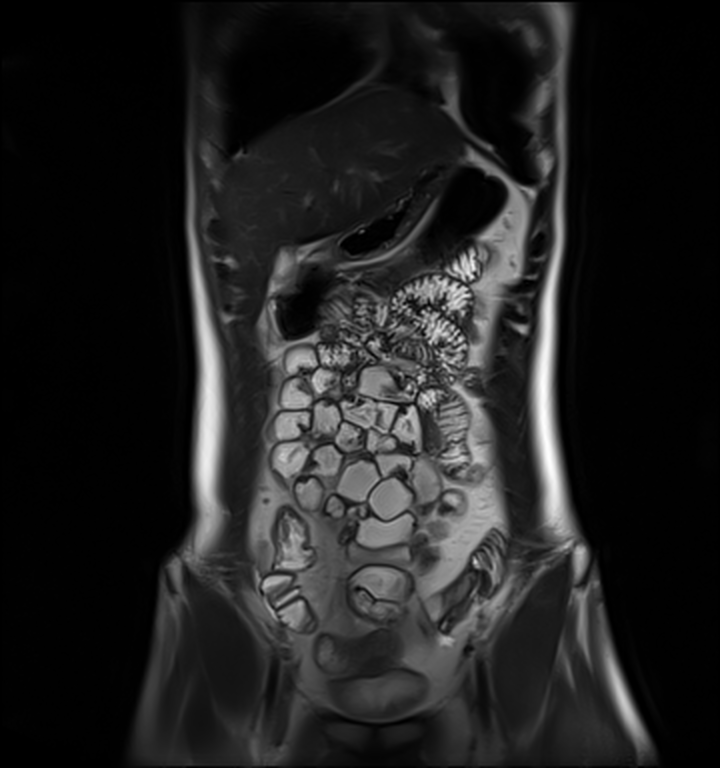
Coronal T2-weighted single-shot (HASTE) MR enterography.
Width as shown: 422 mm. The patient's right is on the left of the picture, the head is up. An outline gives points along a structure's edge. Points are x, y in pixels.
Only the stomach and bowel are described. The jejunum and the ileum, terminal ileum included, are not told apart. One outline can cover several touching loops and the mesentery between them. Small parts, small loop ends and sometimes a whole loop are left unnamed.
This slice shows the stomach, the small intestine on both sides of the midline, the transverse colon on both sides of the midline and the sigmoid colon on the patient's left.
Stomach: outline 438,162 449,164 445,183 421,219 397,245 361,259 336,257 332,251 336,238 391,208 428,166.
The small intestine lies in 2 separate regions: outline 284,504 295,508 305,520 315,550 313,565 300,571 295,580 315,614 317,627 313,633 298,633 278,623 258,591 258,578 274,561 276,550 270,528 276,510; outline 478,242 491,250 491,259 481,277 471,284 477,339 469,346 469,365 479,372 481,393 474,395 461,383 453,389 469,408 467,445 483,468 483,479 475,485 457,486 467,496 465,513 448,519 445,537 433,542 439,550 435,567 427,573 413,572 415,589 403,602 403,615 391,628 401,642 401,653 393,667 377,677 338,679 316,665 314,640 318,634 355,640 376,627 348,607 346,580 360,564 379,562 382,554 366,551 359,559 350,559 338,541 338,524 319,511 300,509 292,490 270,471 268,452 272,442 266,428 278,411 280,387 280,382 270,375 270,362 292,346 318,341 326,319 326,304 340,290 355,286 389,294 420,274 443,268.
The transverse colon is seen at outline 464,162 473,162 501,178 509,190 505,209 485,231 441,267 416,271 387,291 355,285 338,287 323,304 323,317 317,327 301,339 284,341 272,335 266,317 268,300 300,262 331,260 345,268 393,256 414,239 436,205 448,174.
The sigmoid colon occupies outline 492,528 497,528 509,542 507,573 499,591 474,605 451,633 442,633 435,641 424,639 420,614 426,596 445,588 464,569 470,552.